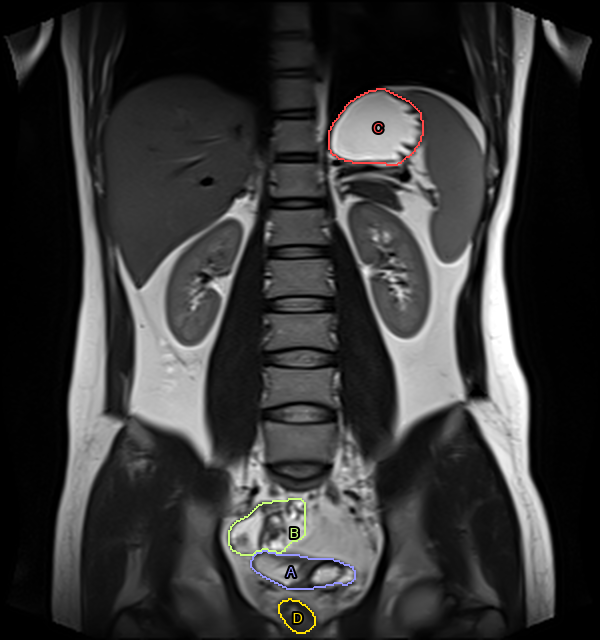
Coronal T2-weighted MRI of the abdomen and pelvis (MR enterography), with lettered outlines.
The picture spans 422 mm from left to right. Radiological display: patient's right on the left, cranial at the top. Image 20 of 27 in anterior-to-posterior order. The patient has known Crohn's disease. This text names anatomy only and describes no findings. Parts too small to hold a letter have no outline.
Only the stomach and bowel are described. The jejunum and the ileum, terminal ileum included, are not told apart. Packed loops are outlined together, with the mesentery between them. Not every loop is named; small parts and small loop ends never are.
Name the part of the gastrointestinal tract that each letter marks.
A: sigmoid colon
B: small intestine (jejunum and ileum)
C: stomach
D: rectum